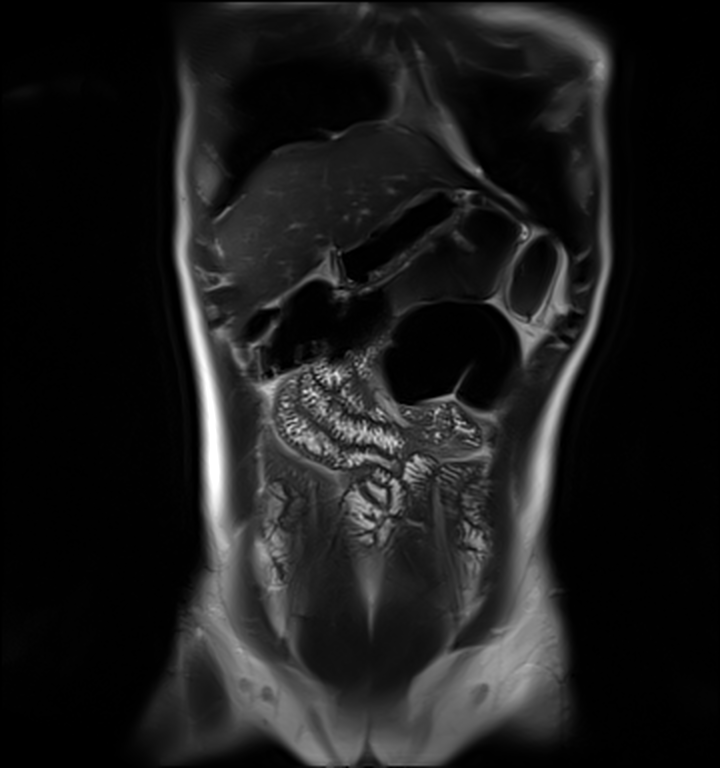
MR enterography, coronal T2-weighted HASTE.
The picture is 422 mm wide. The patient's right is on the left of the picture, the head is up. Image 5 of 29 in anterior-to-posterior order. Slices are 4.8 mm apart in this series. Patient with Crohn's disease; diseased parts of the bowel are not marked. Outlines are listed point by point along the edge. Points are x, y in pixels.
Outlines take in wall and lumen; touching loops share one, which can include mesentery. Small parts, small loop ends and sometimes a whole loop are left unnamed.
Seen on this image: the stomach, the small intestine (jejunum and ileum) on both sides of the midline, the transverse colon on both sides of the midline, the descending colon on the patient's left and the sigmoid colon.
Stomach: outline 434,192 457,194 465,200 457,220 459,225 445,239 383,283 367,287 342,283 334,263 336,250 357,242 374,226 391,220.
Small intestine (jejunum and ileum): outline 392,316 399,321 379,356 375,383 400,404 415,402 427,408 436,400 459,400 470,416 491,426 485,445 475,454 483,456 489,468 489,541 483,559 479,565 462,559 446,537 442,518 436,515 391,553 352,555 334,543 325,529 306,533 295,542 280,571 266,545 260,501 264,491 262,444 264,432 272,427 276,388 284,378 303,372 320,358 335,360 342,352 377,338, excluding the area inside outline 294,454 313,460 325,466 328,470 337,470 347,474 349,478 347,487 334,499 330,495 328,482 313,467 306,465.
The transverse colon lies at outline 476,194 509,210 529,230 527,241 517,248 505,268 503,285 489,303 424,303 388,317 377,337 342,351 335,359 314,359 269,381 252,377 252,344 242,337 242,330 256,310 277,306 294,288 312,278 327,280 338,292 359,292 387,282 450,234 457,236 470,198.
The descending colon lies at outline 538,236 547,236 555,242 559,267 541,321 537,325 528,325 504,305 504,290 510,281 514,260.
The sigmoid colon occupies outline 438,302 457,302 462,306 491,304 505,314 523,356 523,369 505,399 485,409 470,409 455,395 424,397 417,403 394,395 380,369 380,358 394,339 392,332 400,321 398,316.